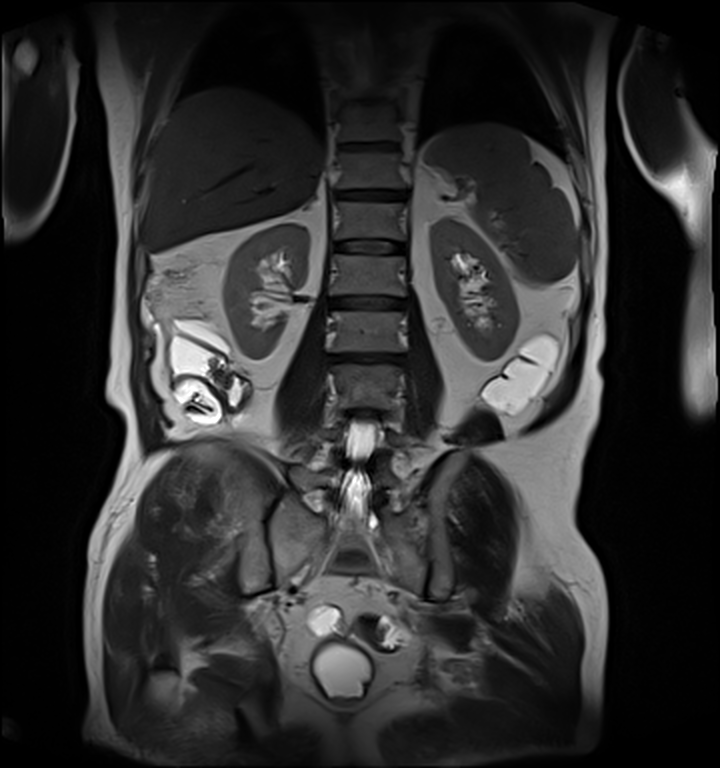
MR enterography, coronal T2-weighted HASTE.
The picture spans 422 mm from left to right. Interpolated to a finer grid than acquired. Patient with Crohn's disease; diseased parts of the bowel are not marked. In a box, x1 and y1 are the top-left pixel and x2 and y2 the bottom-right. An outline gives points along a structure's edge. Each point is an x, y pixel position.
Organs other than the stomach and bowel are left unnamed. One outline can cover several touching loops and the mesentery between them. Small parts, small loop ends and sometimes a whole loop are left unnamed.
This slice shows the small bowel on the patient's right, the cecum on the patient's right, the ascending colon on the patient's right, the descending colon on the patient's left, the sigmoid colon and the rectum.
Small bowel, 2 separate parts: box x1=174 y1=376 x2=227 y2=423; outline 212,360 215,360 220,366 229,366 231,368 233,375 227,387 222,383 221,379 212,377 212,368 210,367.
The cecum lies at outline 166,350 206,362 210,358 217,358 222,364 225,362 227,365 220,365 215,359 209,362 211,377 221,380 226,388 234,372 249,378 253,382 251,403 237,413 230,413 214,386 199,375 178,375 170,387 170,370 164,359.
The ascending colon occupies box x1=164 y1=308 x2=231 y2=363.
The descending colon lies at outline 536,332 557,334 561,348 561,363 545,389 515,417 504,417 480,405 476,398 486,378 499,374 508,358 519,356 514,351 516,346.
The sigmoid colon occupies outline 316,602 337,604 343,612 344,622 351,622 362,612 401,618 409,626 411,639 401,651 382,653 357,635 350,637 332,631 318,637 306,623 308,612.
The rectum occupies box x1=308 y1=634 x2=375 y2=703.